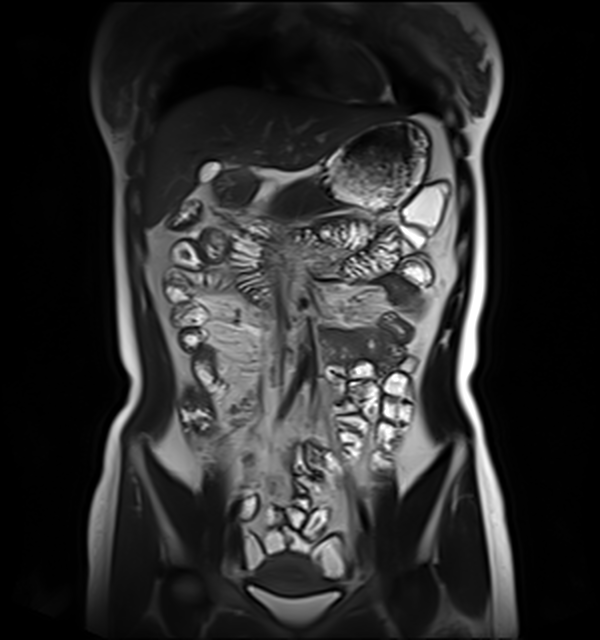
Magnetic resonance enterography at 3 T, coronal T2 HASTE.
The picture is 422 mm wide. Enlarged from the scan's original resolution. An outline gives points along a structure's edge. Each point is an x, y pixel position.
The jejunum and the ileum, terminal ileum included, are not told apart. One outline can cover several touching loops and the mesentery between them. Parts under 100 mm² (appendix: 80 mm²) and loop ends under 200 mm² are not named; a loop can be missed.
Stomach, 2 separate parts: outline 240,166 249,168 262,180 273,180 275,193 265,198 263,207 256,205 253,199 241,207 224,207 216,199 212,189 214,178 222,170; outline 406,116 419,118 431,136 431,165 425,183 401,205 377,215 359,207 338,205 320,183 324,154 356,130 374,122.
The jejunum/ileum appears in 3 parts: outline 330,216 351,216 395,224 401,232 406,252 421,250 429,256 435,279 423,290 425,309 421,317 414,319 407,313 401,314 415,326 415,335 407,344 407,353 397,367 379,384 377,419 365,438 361,457 355,463 344,463 341,471 326,471 322,479 320,470 308,463 304,440 315,440 334,452 340,449 332,406 342,397 342,392 322,375 326,360 320,332 322,328 351,330 375,326 384,312 398,309 386,299 384,288 373,283 344,283 338,270 350,253 345,249 302,249 282,243 277,246 273,263 267,270 271,299 265,305 252,305 231,287 225,291 202,289 197,299 209,310 209,319 203,324 209,334 207,343 215,348 215,367 227,386 210,397 196,385 190,369 190,356 176,341 178,330 170,323 172,304 162,293 162,276 172,265 168,255 170,246 178,238 195,238 204,228 217,228 229,234 236,226 249,224 256,218 269,218 293,228 309,226, excluding the area inside outline 220,264 227,264 229,266 229,269 231,270 231,273 229,275 227,273 224,273 218,267; outline 246,492 255,492 259,496 259,511 251,521 240,521 236,515 236,502; outline 292,476 311,490 315,509 301,526 301,537 315,543 309,553 284,551 270,555 255,571 248,571 242,565 244,532 249,530 261,536 266,531 266,508 270,504 283,508 292,501.
The cecum lies at outline 194,418 215,418 215,433 211,437 184,437 182,428.
The ascending colon occupies outline 186,386 195,386 200,396 209,396 215,404 215,413 219,419 194,417 185,425 180,425 176,408.
The transverse colon appears in 2 parts: outline 188,198 195,198 203,204 199,221 185,231 168,229 166,220; outline 440,178 445,178 451,184 443,221 421,249 406,251 402,232 398,227 398,210 424,184.
The descending colon lies at outline 406,354 419,358 419,367 413,374 417,398 413,425 395,454 395,471 372,475 368,471 368,456 376,445 374,424 380,409 380,384.
The sigmoid colon lies in 2 separate regions: outline 296,440 299,440 305,461 317,468 321,474 323,485 317,491 310,489 305,479 292,475 290,446; outline 320,504 327,504 331,508 331,521 319,541 327,540 332,532 341,532 345,538 343,553 351,568 345,579 326,579 310,555 316,542 302,537 308,516.